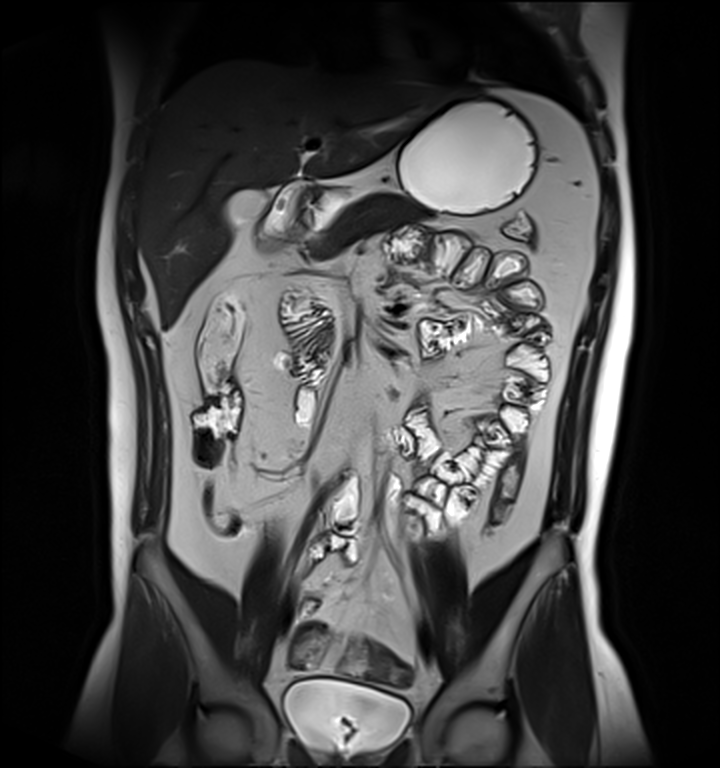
Magnetic resonance enterography at 3 T, coronal T2 HASTE.
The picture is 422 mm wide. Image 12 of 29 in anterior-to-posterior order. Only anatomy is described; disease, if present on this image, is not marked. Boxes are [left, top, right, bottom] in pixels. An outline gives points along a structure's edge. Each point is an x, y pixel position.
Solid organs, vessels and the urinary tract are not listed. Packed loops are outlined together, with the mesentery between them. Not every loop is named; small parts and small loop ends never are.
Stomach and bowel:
- Stomach: box [296, 182, 363, 231]; box [394, 94, 539, 217]
- Duodenum: outline 300,176 311,176 313,185 299,192 293,215 304,230 321,235 269,259 258,259 252,249 254,220 288,178
- Small intestine: box [218, 440, 237, 495]; outline 290,288 303,290 317,298 335,314 335,349 321,364 323,375 313,386 313,417 303,429 294,423 294,392 300,384 308,382 292,377 289,369 274,363 274,356 280,350 292,351 288,338 276,321 278,300; box [298, 596, 321, 617]; outline 350,472 359,478 359,527 353,535 359,542 361,553 359,563 353,569 344,567 337,549 328,551 317,561 310,559 306,551 312,538 334,529 330,521 332,502; outline 402,224 429,226 438,234 442,230 461,230 476,246 485,246 492,254 502,250 525,254 531,264 531,279 545,292 543,313 553,334 553,341 543,346 543,355 551,358 545,403 529,416 525,433 511,457 483,486 479,511 447,535 435,541 422,535 415,543 406,539 400,527 406,510 392,505 388,492 392,472 401,474 403,487 411,490 414,480 422,475 422,468 413,459 400,459 398,450 386,437 388,430 402,423 406,410 427,402 431,404 431,423 443,445 454,456 461,452 470,445 474,430 478,429 472,423 474,416 500,413 494,398 508,373 504,352 518,340 504,339 488,327 435,361 420,359 416,322 422,316 455,318 477,308 484,298 496,296 475,287 462,291 440,285 425,271 412,271 401,263 384,261 380,253 384,238
- Appendix: outline 206,480 213,482 213,523 218,528 225,528 232,508 241,516 243,525 235,537 216,537 206,527 202,513 202,490
- Cecum: outline 202,418 207,418 223,432 225,447 221,452 221,465 215,469 202,469 192,463 192,430
- Ascending colon: box [190, 340, 245, 441]
- Transverse colon: box [194, 290, 247, 347]; outline 520,208 535,220 539,228 539,249 535,253 525,243 508,239 500,233 500,226 513,220 512,216
- Descending colon: outline 524,434 527,436 527,467 513,513 507,518 507,523 496,527 491,535 482,535 480,532 488,513 490,494 496,487 496,476 508,463
- Sigmoid colon: box [286, 620, 331, 671]; box [334, 632, 417, 689]